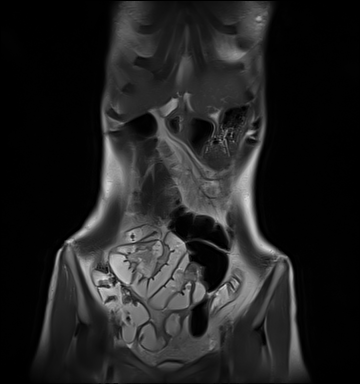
Bowel MRI (enterography), T2-weighted, coronal plane.
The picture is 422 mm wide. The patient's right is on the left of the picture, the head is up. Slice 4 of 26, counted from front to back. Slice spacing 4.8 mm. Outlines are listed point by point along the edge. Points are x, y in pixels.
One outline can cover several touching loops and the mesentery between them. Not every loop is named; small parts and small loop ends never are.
Stomach: outline 174,96 180,100 180,110 183,110 188,114 199,114 209,117 217,124 219,123 220,112 224,108 246,101 251,103 251,115 247,120 247,130 239,141 230,164 226,168 213,170 205,166 187,145 169,131 165,119 158,112 158,106.
The small bowel occupies outline 137,216 145,220 159,218 159,229 163,236 169,231 185,243 188,258 191,261 183,280 200,279 206,290 209,292 209,294 203,297 208,306 207,321 209,322 205,326 207,332 198,338 189,334 178,340 172,339 163,348 153,352 144,349 134,341 138,336 140,328 149,320 150,314 150,320 159,330 162,328 163,320 168,311 151,308 145,299 142,299 142,301 140,299 136,299 133,302 129,301 129,289 110,270 109,262 107,261 110,251 120,243 124,232 136,224 135,218, minus the area inside outline 165,247 166,247 168,250 168,253 167,254 166,259 163,263 162,263 158,267 158,264 160,261 160,258 163,255 163,254 164,253 and outline 143,249 148,250 151,255 143,263 141,260 131,261 128,258 129,255.
The cecum occupies outline 126,298 131,303 140,300 149,310 148,320 139,328 137,336 130,345 124,342 120,329 115,323 112,314 107,310 111,306.
Ascending colon: outline 98,252 102,253 104,262 108,262 109,270 117,278 128,295 127,297 110,306 102,302 88,275 95,261 95,255.
The transverse colon appears in 2 parts: outline 145,113 151,114 156,121 157,126 153,136 157,140 155,148 157,158 150,164 142,175 140,175 135,165 135,141 126,130 125,124 132,118; outline 156,163 162,163 168,170 171,180 179,191 180,201 187,207 188,212 211,217 216,222 220,222 223,225 225,231 227,229 226,215 228,213 232,215 233,243 229,252 198,240 185,242 167,228 169,220 161,219 155,206 155,185 153,182.
The sigmoid colon is seen at outline 193,241 217,247 227,253 228,267 221,281 222,284 231,276 231,272 235,268 240,270 243,276 242,284 236,298 214,315 209,312 213,292 210,291 204,284 202,278 203,268 189,258 190,250 186,247 186,243.